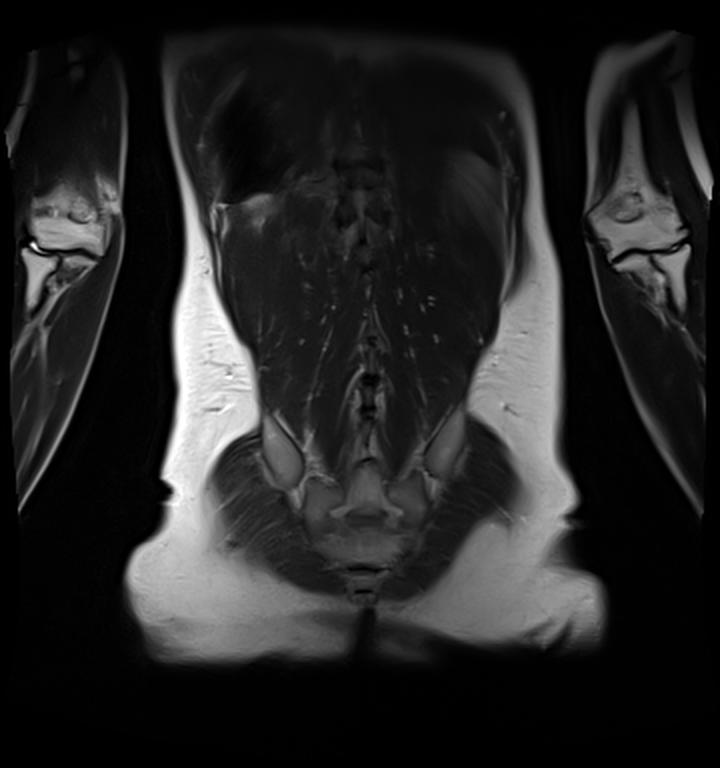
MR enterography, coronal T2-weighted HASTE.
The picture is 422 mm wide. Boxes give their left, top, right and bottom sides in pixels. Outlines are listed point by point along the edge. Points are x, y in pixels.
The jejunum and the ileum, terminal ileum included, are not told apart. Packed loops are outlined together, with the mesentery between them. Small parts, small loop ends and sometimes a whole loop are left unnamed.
None of the segments from stomach to rectum is seen here.